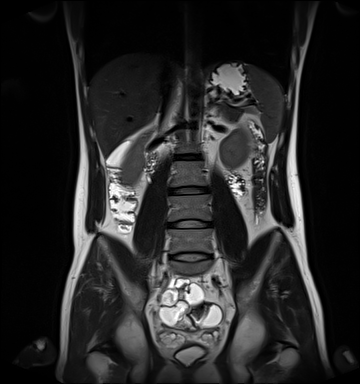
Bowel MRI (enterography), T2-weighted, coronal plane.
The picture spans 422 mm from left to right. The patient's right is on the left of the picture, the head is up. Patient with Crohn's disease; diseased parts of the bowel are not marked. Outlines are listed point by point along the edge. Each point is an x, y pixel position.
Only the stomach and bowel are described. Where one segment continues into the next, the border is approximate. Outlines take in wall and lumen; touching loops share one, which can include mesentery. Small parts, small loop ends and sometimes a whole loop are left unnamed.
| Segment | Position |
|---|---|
| stomach | outline (226, 61) (239, 62) (245, 68) (248, 83) (245, 91) (240, 95) (226, 93) (212, 85) (208, 80) (210, 73) (215, 67) |
| duodenum | outline (152, 151) (157, 153) (158, 159) (154, 167) (154, 171) (152, 173) (148, 173) (144, 169) (146, 165) (145, 153) |
| jejunum/ileum | outline (173, 277) (187, 278) (191, 282) (197, 283) (203, 290) (203, 299) (191, 304) (186, 310) (185, 314) (191, 322) (191, 326) (187, 329) (169, 327) (161, 321) (158, 315) (158, 299); outline (229, 173) (239, 174) (245, 180) (247, 190) (242, 196) (237, 197) (231, 191) (226, 180) (226, 176) |
| ascending colon | outline (127, 140) (130, 142) (130, 146) (122, 165) (121, 181) (131, 186) (134, 190) (137, 205) (134, 211) (135, 219) (132, 229) (124, 234) (118, 229) (110, 212) (105, 160) (116, 146) |
| descending colon | outline (249, 119) (253, 120) (261, 128) (264, 139) (268, 144) (269, 157) (266, 172) (267, 204) (257, 225) (254, 223) (251, 177) (252, 159) (257, 156) (258, 151) (257, 142) (248, 127) (247, 122) |
| sigmoid colon | outline (203, 301) (215, 303) (222, 309) (222, 320) (215, 327) (198, 328) (194, 325) (192, 326) (192, 320) (188, 312) (189, 308) |
| rectum | outline (191, 342) (198, 343) (205, 347) (207, 349) (207, 353) (190, 366) (186, 367) (173, 357) (173, 354) (185, 344) |